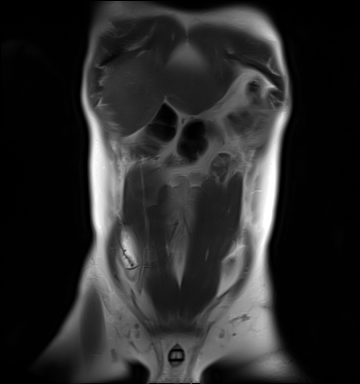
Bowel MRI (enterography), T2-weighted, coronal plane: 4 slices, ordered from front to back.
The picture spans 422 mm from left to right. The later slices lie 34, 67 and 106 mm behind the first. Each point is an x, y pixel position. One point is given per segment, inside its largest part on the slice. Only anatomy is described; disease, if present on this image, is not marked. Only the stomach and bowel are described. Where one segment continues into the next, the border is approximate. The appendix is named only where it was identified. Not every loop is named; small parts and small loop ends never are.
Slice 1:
Small intestine (jejunum and ileum) (128, 252), transverse colon (193, 143).
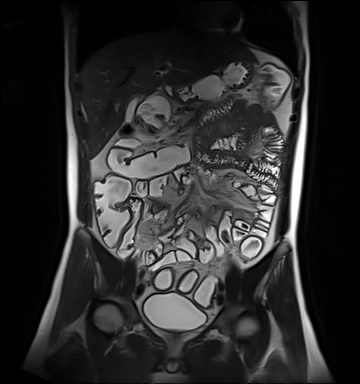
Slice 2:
Stomach (237, 74), small intestine (jejunum and ileum) (271, 199), cecum (111, 225), ascending colon (109, 192), transverse colon (152, 114), descending colon (272, 93), sigmoid colon (203, 295).
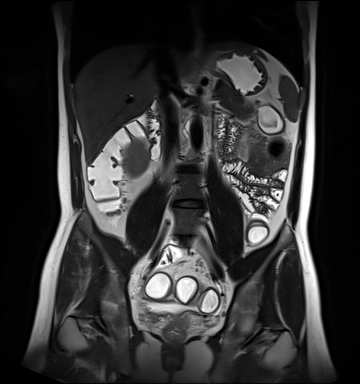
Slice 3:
Stomach (247, 75), duodenum (153, 132), small intestine (jejunum and ileum) (269, 201), ascending colon (104, 175), transverse colon (142, 119), descending colon (269, 120), sigmoid colon (160, 287), rectum (174, 333).
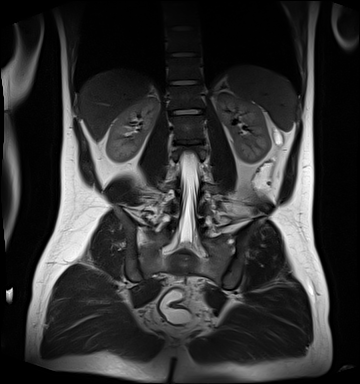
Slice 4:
Descending colon (261, 181), rectum (169, 307).
In order along the tract: stomach (slices 2 and 3); duodenum (slice 3); small intestine (jejunum and ileum) (slices 1, 2 and 3); cecum (slice 2); ascending colon (slices 2 and 3); transverse colon (slices 1, 2 and 3); descending colon (slices 2, 3 and 4); sigmoid colon (slices 2 and 3); rectum (slices 3 and 4).